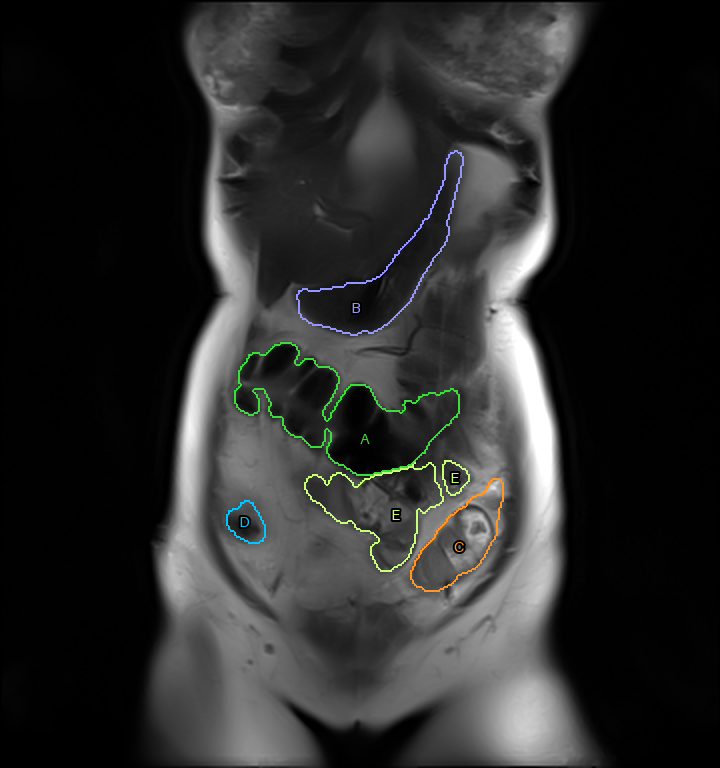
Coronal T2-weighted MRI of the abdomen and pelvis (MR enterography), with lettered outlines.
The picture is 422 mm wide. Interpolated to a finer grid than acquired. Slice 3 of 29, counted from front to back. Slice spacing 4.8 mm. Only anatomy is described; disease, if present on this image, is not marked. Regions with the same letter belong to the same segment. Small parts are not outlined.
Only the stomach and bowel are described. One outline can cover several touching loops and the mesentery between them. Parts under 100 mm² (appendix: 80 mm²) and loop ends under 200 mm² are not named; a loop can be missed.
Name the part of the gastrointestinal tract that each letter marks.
A: transverse colon
B: stomach
C: sigmoid colon
D: cecum
E: small intestine